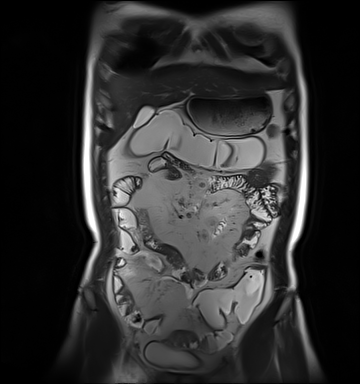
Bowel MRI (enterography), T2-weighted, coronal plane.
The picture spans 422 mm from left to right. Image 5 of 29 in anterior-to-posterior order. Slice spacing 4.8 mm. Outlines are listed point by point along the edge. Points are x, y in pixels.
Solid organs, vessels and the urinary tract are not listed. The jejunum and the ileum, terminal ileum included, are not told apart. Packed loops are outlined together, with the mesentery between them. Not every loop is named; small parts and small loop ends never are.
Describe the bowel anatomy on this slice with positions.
The stomach is seen at outline 259,93 265,93 270,97 272,114 265,127 252,134 243,136 210,134 198,129 184,113 185,102 194,95 222,99 240,99.
Small intestine (jejunum and ileum), 5 separate parts: outline 141,173 147,173 148,175 142,179 141,188 131,196 126,206 135,214 139,208 146,211 149,225 156,238 162,243 174,246 180,252 190,270 197,268 206,274 221,261 228,260 231,264 231,266 227,268 227,273 223,278 210,280 198,287 190,298 186,297 184,288 179,282 160,278 163,276 168,276 172,269 172,265 163,255 161,257 165,264 165,270 162,273 157,273 148,267 143,258 127,254 118,248 119,227 111,210 111,188 117,179 128,175 140,177, minus the area inside outline 130,230 138,230 140,232 142,243 145,247 145,249 141,249 139,247 132,234 129,231; outline 116,257 123,257 129,266 129,269 135,274 134,275 123,275 118,273 131,292 135,306 139,309 142,316 150,318 160,314 163,316 161,324 152,334 147,334 141,329 130,326 118,312 112,291 112,275; outline 163,152 167,152 177,160 187,164 194,171 194,173 192,174 178,167 181,173 181,177 176,180 170,180 165,177 165,169 150,172 147,168 149,160 159,156; outline 177,329 192,331 199,337 208,332 227,329 233,334 233,339 225,347 212,352 207,352 199,348 193,350 173,348 162,343 163,339; outline 267,161 273,163 277,169 271,181 280,185 277,194 278,215 269,225 261,230 255,247 245,256 240,256 234,261 233,247 241,237 242,226 249,217 249,208 243,195 234,189 225,188 212,193 209,192 208,179 214,175 246,174 251,169.
The transverse colon occupies outline 162,109 175,110 194,132 213,138 258,136 265,144 265,157 259,165 253,168 220,171 188,164 177,159 167,151 154,152 142,157 128,157 125,155 123,149 130,133 143,124 155,111.
The descending colon occupies outline 259,249 264,251 264,260 262,263 267,271 265,291 261,300 258,300 249,295 236,284 242,271 252,263 255,252.
The sigmoid colon is seen at outline 236,282 235,284 249,296 262,301 254,309 247,322 240,323 232,312 226,316 227,323 225,328 214,331 205,323 192,301 195,295 204,288 228,287.